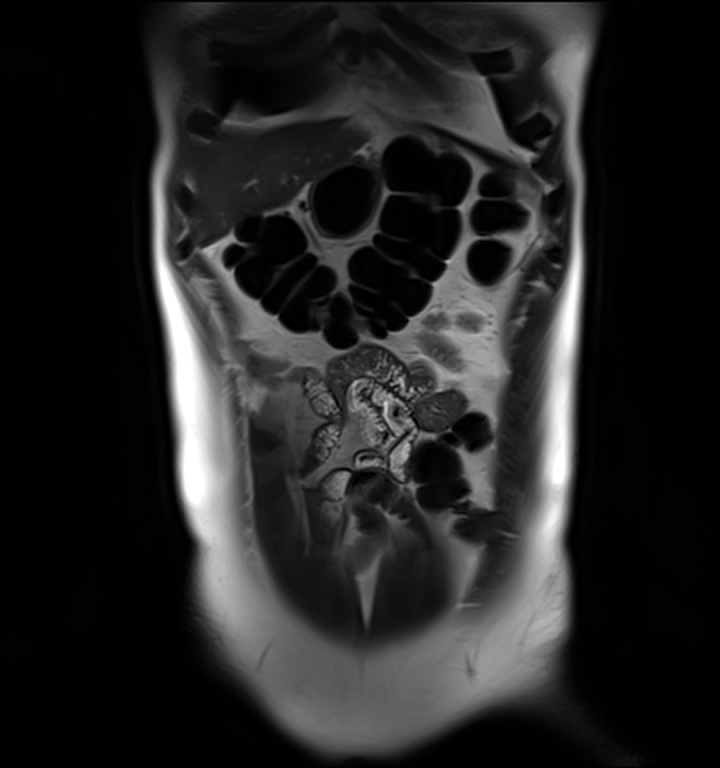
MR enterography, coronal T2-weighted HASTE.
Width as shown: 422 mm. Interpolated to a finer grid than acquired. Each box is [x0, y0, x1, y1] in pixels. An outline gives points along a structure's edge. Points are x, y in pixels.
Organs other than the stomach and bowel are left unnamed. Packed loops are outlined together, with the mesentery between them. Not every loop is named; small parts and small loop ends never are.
The slice passes through the stomach, the small intestine on both sides, the transverse colon on both sides and the sigmoid colon on the left side.
{"stomach": "box [308, 156, 383, 239]", "small intestine": "outline 362,344 383,346 406,364 425,362 435,374 438,390 457,388 467,396 467,411 439,434 437,443 420,443 409,460 411,475 417,482 413,490 417,523 350,499 347,523 343,529 330,529 316,521 304,490 313,488 332,468 350,465 354,452 366,443 362,422 357,415 348,415 333,453 317,469 300,475 298,468 312,432 322,420 312,411 297,383 282,377 270,385 250,371 250,360 277,362 283,366 284,376 294,368 323,372 332,358; box [420, 334, 463, 371]", "transverse colon": "outline 398,136 419,136 436,154 457,152 473,170 469,191 459,204 463,218 461,239 447,260 445,273 433,284 431,299 401,329 390,331 383,339 362,335 347,349 332,347 319,331 288,331 238,287 234,272 222,263 222,250 234,241 236,222 244,214 289,212 305,230 309,251 337,272 337,289 345,292 346,262 356,248 370,243 378,231 382,206 392,195 378,175 378,160 382,148; box [466, 164, 529, 287]", "sigmoid colon": "outline 466,412 483,412 493,422 493,439 487,447 468,451 460,443 453,448 461,462 461,477 469,486 469,493 463,499 481,512 481,533 477,541 464,541 452,533 452,524 460,516 451,507 441,511 422,509 414,495 420,482 414,479 410,469 416,448 424,442 437,444 440,434 449,430"}